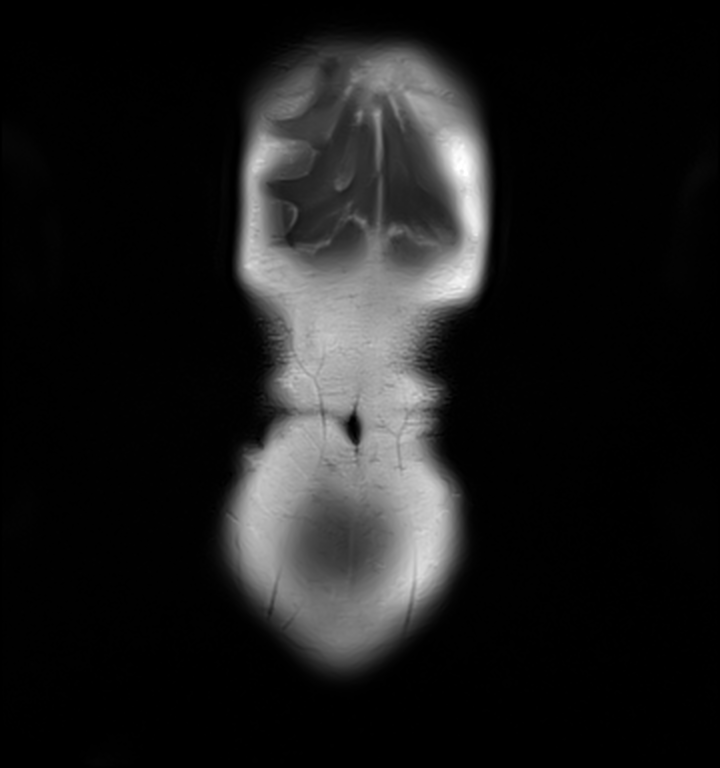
Magnetic resonance enterography at 3 T, coronal T2 HASTE.
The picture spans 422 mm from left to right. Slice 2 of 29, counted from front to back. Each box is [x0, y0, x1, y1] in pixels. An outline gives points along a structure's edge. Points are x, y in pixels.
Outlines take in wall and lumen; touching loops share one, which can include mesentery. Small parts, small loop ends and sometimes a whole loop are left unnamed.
This image shows no part of the stomach, small intestine, colon or rectum.